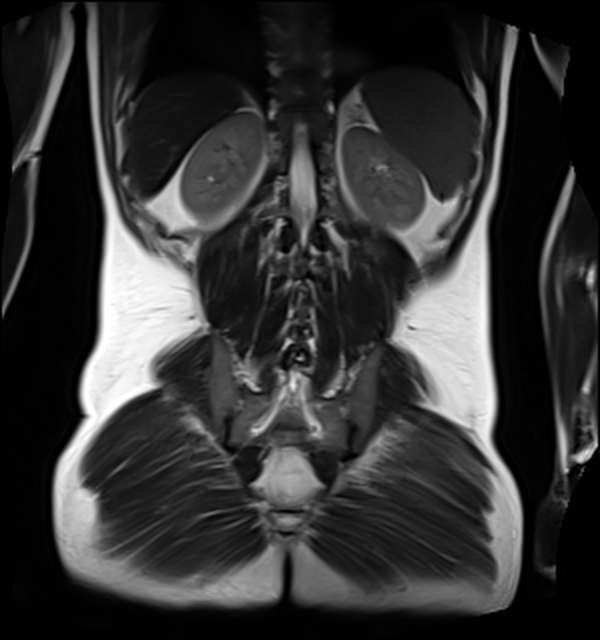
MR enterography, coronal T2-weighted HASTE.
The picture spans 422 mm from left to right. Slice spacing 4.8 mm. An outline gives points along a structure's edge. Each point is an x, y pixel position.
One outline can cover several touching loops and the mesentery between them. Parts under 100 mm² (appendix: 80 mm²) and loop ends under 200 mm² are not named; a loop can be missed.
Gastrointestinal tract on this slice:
- Rectum: outline 288,462 301,468 301,477 305,480 305,489 299,497 286,497 278,491 278,476